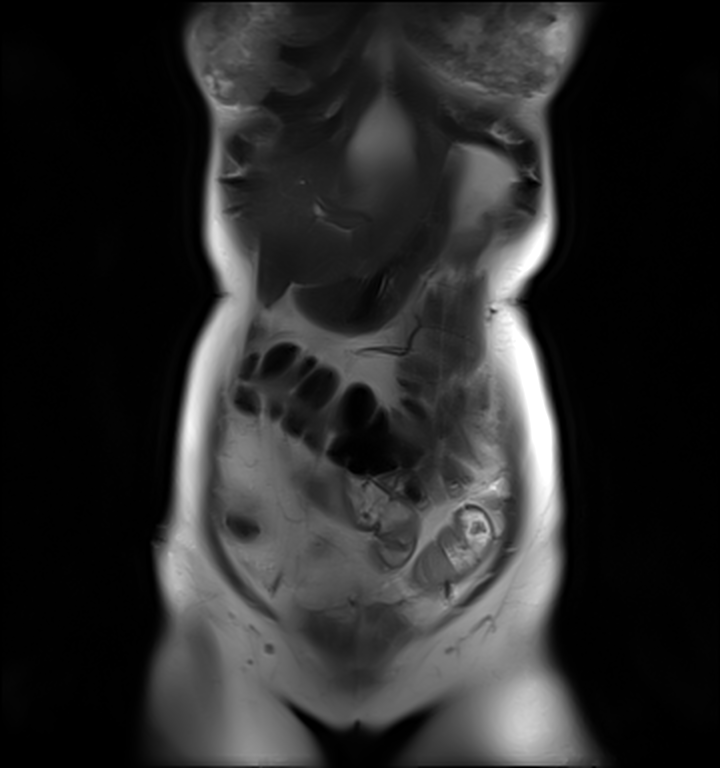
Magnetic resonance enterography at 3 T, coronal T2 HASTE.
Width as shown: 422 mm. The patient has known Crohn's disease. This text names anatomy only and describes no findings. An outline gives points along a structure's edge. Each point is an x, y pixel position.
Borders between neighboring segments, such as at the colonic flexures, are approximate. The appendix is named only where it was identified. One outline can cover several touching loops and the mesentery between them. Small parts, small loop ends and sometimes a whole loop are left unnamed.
{"stomach": "outline 454,150 461,152 463,165 447,220 449,235 423,274 411,301 373,333 350,335 302,319 296,299 298,290 365,282 386,269 394,254 428,217 444,179 446,158", "jejunum/ileum": "outline 414,462 414,468 428,462 435,466 435,481 443,501 425,513 417,510 417,533 409,557 391,571 380,571 370,555 370,546 378,538 356,529 351,521 336,521 310,499 304,482 317,474 327,484 332,474 341,472 357,486 364,478 407,468; outline 444,460 459,464 469,474 469,481 455,495 446,491 442,479", "cecum": "outline 244,500 253,502 265,524 265,537 259,543 248,543 236,537 226,525 228,510 237,508", "transverse colon": "outline 280,342 297,346 296,364 313,358 318,366 329,366 337,372 337,389 323,410 326,420 350,384 369,386 382,408 400,412 404,400 415,402 422,394 439,394 453,388 459,394 459,413 411,465 356,475 328,457 327,429 321,447 310,447 301,437 290,435 282,418 270,415 270,402 263,389 253,390 259,398 257,413 248,415 236,407 238,370 248,354 265,354", "sigmoid colon": "outline 492,478 503,482 503,501 497,535 481,563 439,591 416,587 410,570 420,550 446,518 465,506 472,496 481,494"}